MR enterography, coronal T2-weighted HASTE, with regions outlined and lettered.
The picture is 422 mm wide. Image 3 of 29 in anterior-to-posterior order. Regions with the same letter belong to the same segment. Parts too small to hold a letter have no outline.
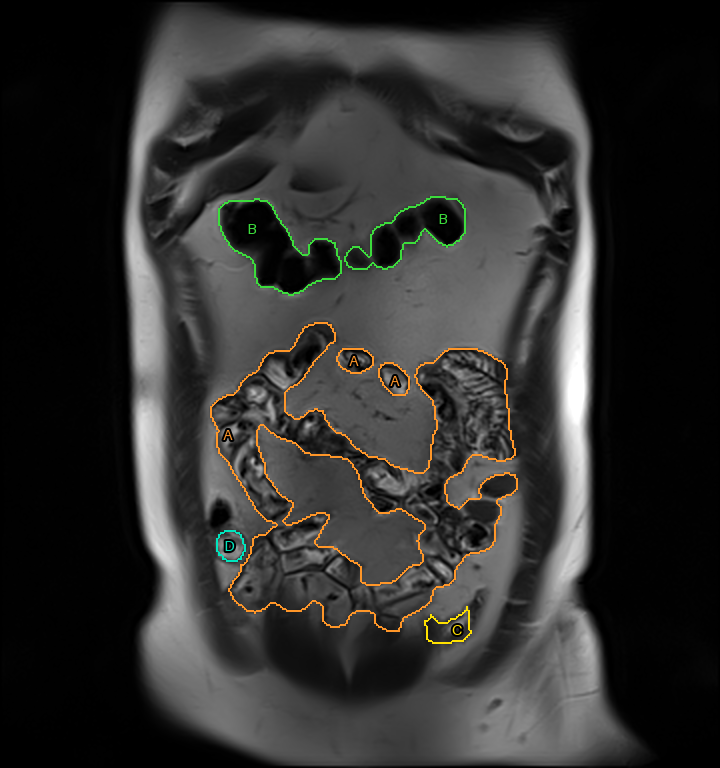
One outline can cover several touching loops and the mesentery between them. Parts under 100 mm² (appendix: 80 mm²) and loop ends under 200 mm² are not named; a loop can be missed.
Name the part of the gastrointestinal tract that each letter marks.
A: small intestine (jejunum and ileum)
B: transverse colon
C: sigmoid colon
D: cecum